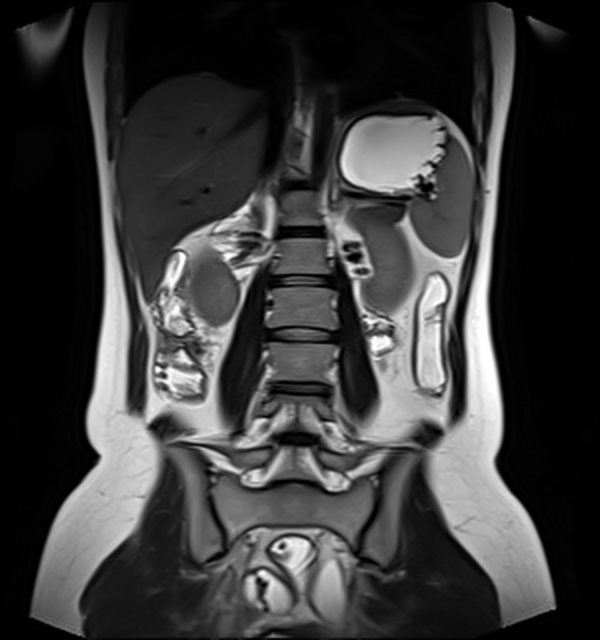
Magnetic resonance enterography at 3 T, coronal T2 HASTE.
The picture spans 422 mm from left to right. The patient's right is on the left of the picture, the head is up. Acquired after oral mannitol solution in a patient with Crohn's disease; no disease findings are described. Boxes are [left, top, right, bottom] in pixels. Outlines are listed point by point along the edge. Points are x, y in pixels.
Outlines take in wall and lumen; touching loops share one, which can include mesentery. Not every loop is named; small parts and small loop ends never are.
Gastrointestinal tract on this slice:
- Stomach: box [336, 112, 449, 197]
- Duodenum: outline 244,202 251,202 251,213 241,228 241,237 237,242 239,253 231,263 226,263 212,247 208,234 220,218 231,214
- Small intestine: box [240, 566, 299, 617]; box [362, 312, 397, 359]
- Ascending colon: box [154, 286, 209, 401]
- Transverse colon: box [162, 248, 189, 285]
- Descending colon: box [412, 272, 451, 397]
- Sigmoid colon: box [266, 534, 317, 573]; box [306, 560, 345, 625]